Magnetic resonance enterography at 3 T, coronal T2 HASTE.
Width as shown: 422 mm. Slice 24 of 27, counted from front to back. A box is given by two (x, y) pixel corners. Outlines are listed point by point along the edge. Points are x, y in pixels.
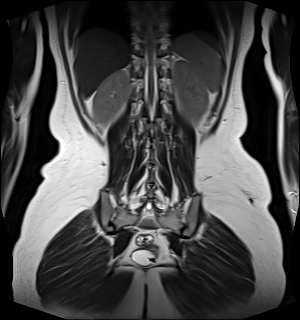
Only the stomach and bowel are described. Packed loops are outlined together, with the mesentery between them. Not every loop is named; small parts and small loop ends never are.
This slice shows the sigmoid colon and the rectum.
Sigmoid colon: box (135, 234)-(154, 246).
The rectum lies at box (129, 244)-(159, 266).